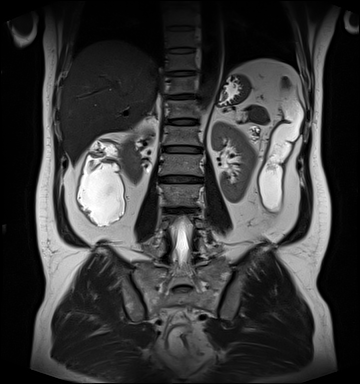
Magnetic resonance enterography at 3 T, coronal T2 HASTE.
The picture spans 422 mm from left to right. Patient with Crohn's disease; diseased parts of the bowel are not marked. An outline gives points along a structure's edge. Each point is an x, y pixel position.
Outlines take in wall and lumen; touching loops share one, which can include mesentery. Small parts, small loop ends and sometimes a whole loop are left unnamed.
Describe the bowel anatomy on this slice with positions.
Seen on this image: the stomach on the left side, the jejunum/ileum on the left side, the ascending colon on the right side, the descending colon on the left side and the rectum.
The stomach lies at outline (231, 74) (244, 74) (249, 79) (252, 88) (248, 96) (238, 104) (216, 105) (215, 100) (218, 91).
Jejunum/ileum: outline (253, 124) (260, 128) (260, 135) (255, 140) (251, 138) (249, 133) (250, 126).
Ascending colon: outline (100, 135) (118, 143) (116, 160) (125, 188) (124, 197) (126, 202) (125, 212) (121, 218) (108, 226) (102, 227) (88, 220) (79, 210) (75, 199) (78, 178) (85, 156) (91, 143).
The descending colon lies at outline (287, 97) (297, 98) (300, 101) (303, 106) (304, 115) (299, 137) (294, 144) (285, 166) (283, 205) (279, 213) (273, 214) (269, 213) (261, 204) (257, 188) (257, 174) (263, 161) (270, 133) (282, 117) (280, 107).
The rectum occupies outline (177, 324) (184, 324) (190, 328) (190, 331) (185, 336) (188, 345) (188, 355) (183, 359) (175, 358) (165, 347) (165, 340) (169, 329).